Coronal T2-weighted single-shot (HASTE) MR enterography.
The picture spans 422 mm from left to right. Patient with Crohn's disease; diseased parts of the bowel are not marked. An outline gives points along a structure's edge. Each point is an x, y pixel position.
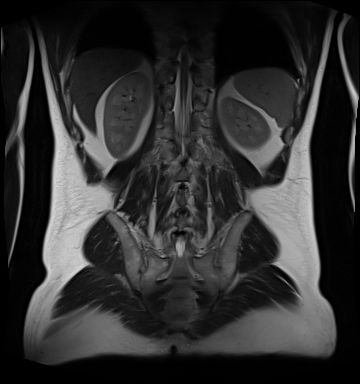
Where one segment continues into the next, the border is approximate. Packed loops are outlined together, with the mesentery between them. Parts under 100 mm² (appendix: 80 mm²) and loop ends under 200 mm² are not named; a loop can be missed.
This image shows no part of the stomach, small intestine, colon or rectum.